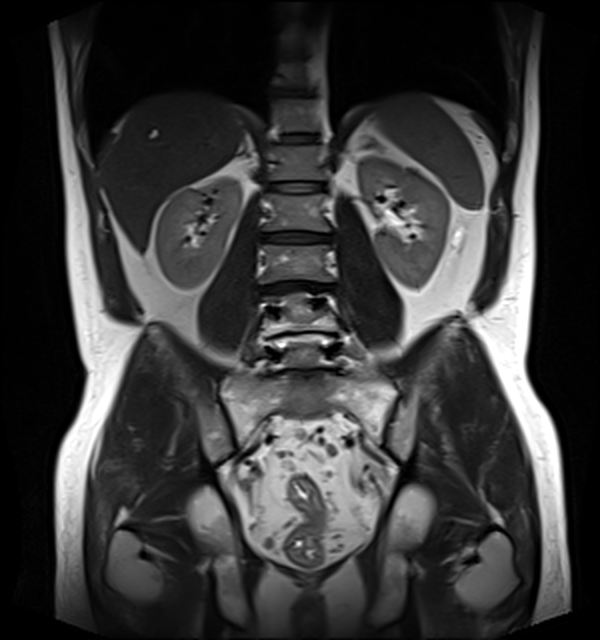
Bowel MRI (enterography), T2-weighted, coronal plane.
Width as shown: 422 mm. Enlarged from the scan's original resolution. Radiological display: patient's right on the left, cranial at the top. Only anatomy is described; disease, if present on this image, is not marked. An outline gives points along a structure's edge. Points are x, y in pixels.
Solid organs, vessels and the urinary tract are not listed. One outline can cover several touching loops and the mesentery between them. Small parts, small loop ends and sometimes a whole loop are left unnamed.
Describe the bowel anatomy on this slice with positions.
Seen on this image: the descending colon on the left side, the sigmoid colon and the rectum.
Descending colon: outline (456, 228) (463, 230) (463, 243) (459, 251) (452, 251) (450, 236).
The sigmoid colon is seen at outline (302, 472) (313, 478) (317, 484) (317, 489) (314, 489) (307, 497) (294, 497) (292, 495) (288, 499) (286, 491) (288, 480) (294, 474).
The rectum occupies outline (314, 490) (319, 490) (323, 502) (323, 559) (313, 567) (300, 567) (294, 565) (282, 551) (286, 534) (306, 521) (304, 512) (298, 511) (290, 503) (290, 498) (307, 498).